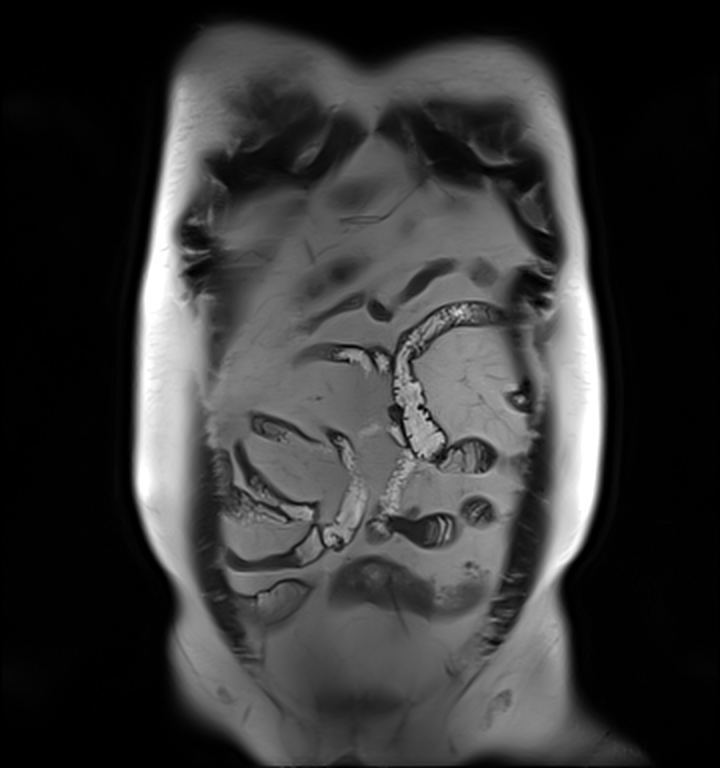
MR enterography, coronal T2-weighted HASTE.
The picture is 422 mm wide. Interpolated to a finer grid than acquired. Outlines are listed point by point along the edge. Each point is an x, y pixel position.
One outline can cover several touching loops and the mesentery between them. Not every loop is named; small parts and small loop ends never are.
This slice shows the small intestine on both sides, the transverse colon and the sigmoid colon.
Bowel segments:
- Small intestine: outline (238, 440) (245, 444) (251, 465) (274, 488) (296, 502) (319, 502) (320, 522) (329, 522) (334, 517) (352, 476) (357, 476) (367, 490) (367, 509) (355, 537) (341, 551) (326, 551) (311, 565) (299, 569) (246, 571) (230, 565) (230, 552) (246, 560) (283, 554) (306, 531) (299, 523) (264, 521) (248, 525) (226, 513) (224, 492) (228, 476) (216, 465) (216, 454) (229, 454) (231, 479) (234, 484) (243, 486) (242, 472) (234, 457) (234, 444); outline (280, 578) (303, 578) (311, 584) (311, 593) (287, 619) (264, 625) (254, 617) (246, 598); outline (252, 412) (263, 412) (291, 422) (305, 434) (305, 439) (280, 443) (254, 433) (250, 429); outline (460, 300) (489, 302) (505, 312) (507, 321) (503, 325) (450, 329) (433, 340) (429, 349) (413, 362) (413, 369) (423, 386) (427, 407) (433, 419) (445, 430) (447, 439) (457, 442) (468, 436) (477, 436) (497, 450) (499, 459) (491, 469) (477, 475) (442, 471) (427, 461) (418, 461) (415, 471) (407, 478) (401, 490) (401, 509) (405, 512) (408, 508) (417, 508) (422, 516) (436, 512) (451, 514) (459, 526) (459, 535) (451, 545) (422, 549) (403, 535) (372, 543) (366, 537) (366, 522) (372, 517) (402, 455) (402, 448) (388, 435) (388, 406) (392, 403) (390, 380) (379, 373) (366, 373) (349, 363) (321, 359) (296, 363) (296, 356) (314, 344) (381, 346) (393, 352) (398, 336) (404, 330) (417, 324) (434, 308); outline (352, 296) (359, 296) (361, 305) (345, 313) (340, 313) (335, 317) (330, 317) (325, 323) (320, 323) (311, 331) (304, 329) (304, 324) (314, 314) (319, 314) (322, 310) (327, 310) (330, 306) (339, 304); outline (326, 428) (339, 430) (351, 440) (357, 456) (353, 471) (348, 471) (338, 459) (324, 433); outline (370, 300) (377, 300) (384, 306) (391, 308) (393, 312) (391, 319) (387, 321) (374, 319) (368, 311); outline (438, 258) (455, 258) (459, 267) (447, 275) (432, 279) (423, 291) (400, 303) (398, 296) (410, 278) (428, 262); outline (470, 496) (483, 496) (493, 504) (493, 523) (474, 527) (464, 521) (460, 504); outline (472, 258) (483, 258) (497, 270) (499, 277) (491, 287) (478, 287) (468, 277) (466, 264); outline (520, 384) (527, 384) (533, 394) (533, 407) (529, 413) (510, 407) (504, 397)
- Transverse colon: outline (342, 258) (359, 260) (359, 273) (319, 301) (300, 305) (298, 292) (304, 280)
- Sigmoid colon: outline (360, 556) (385, 556) (405, 566) (410, 576) (429, 584) (438, 602) (468, 584) (479, 586) (481, 597) (465, 613) (431, 619) (413, 611) (380, 611) (373, 603) (355, 609) (330, 607) (326, 601) (330, 574) (340, 564)